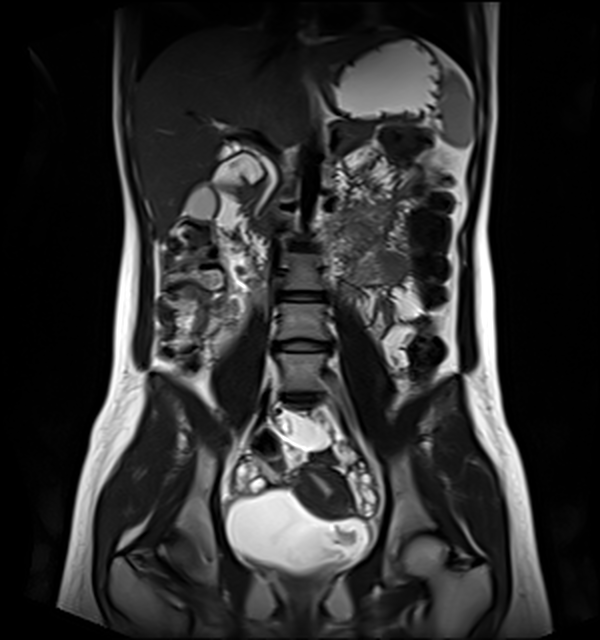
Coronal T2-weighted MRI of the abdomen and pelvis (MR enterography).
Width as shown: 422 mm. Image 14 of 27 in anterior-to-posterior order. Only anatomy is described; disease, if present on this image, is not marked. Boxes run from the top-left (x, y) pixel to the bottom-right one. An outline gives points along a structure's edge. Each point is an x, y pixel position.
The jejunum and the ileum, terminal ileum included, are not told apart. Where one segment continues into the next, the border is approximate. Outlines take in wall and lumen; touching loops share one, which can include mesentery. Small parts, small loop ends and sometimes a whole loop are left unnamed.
This slice shows the stomach, the duodenum, the small bowel on both sides of the midline, the cecum on the patient's right, the ascending colon on the patient's right, the transverse colon on the patient's left, the descending colon on the patient's left and the sigmoid colon.
The stomach occupies box (324, 36) to (443, 123).
The duodenum lies in 2 separate regions: outline 236,150 257,154 267,172 259,185 239,190 239,197 251,214 251,225 269,240 267,263 261,277 246,248 239,241 222,235 212,223 216,207 212,172 218,160; box (332, 160) to (349, 207).
The small bowel lies in 4 separate regions: outline 216,232 235,242 245,252 247,261 255,270 255,277 245,282 249,286 249,293 245,296 245,309 239,323 226,323 226,316 222,311 219,327 209,339 201,342 200,347 202,328 212,317 210,296 228,291 228,274 224,273 226,268 218,263 218,258 214,255 218,248 212,243 212,236; box (230, 456) to (265, 495); outline 274,400 279,400 282,408 306,416 318,404 323,404 333,414 335,425 345,436 345,445 361,450 369,460 377,486 377,511 371,519 362,519 358,515 346,480 332,471 338,458 332,453 331,445 317,451 312,449 309,459 294,465 289,481 284,481 288,475 286,450 282,447 278,430 273,425 266,425 266,414; outline 366,142 375,144 400,166 408,162 419,164 423,170 423,183 433,186 427,199 407,216 409,269 421,292 423,307 431,315 417,322 417,329 407,344 409,363 403,373 388,371 390,366 378,338 368,329 360,312 344,303 336,284 326,277 328,250 322,245 322,224 334,212 350,209 350,178 340,158.
The cecum lies at box (156, 288) to (211, 373).
The ascending colon occupies outline 178,216 207,220 215,228 211,243 217,248 213,252 215,261 225,274 225,291 208,291 202,295 199,287 192,287 172,289 160,295 158,242.
The transverse colon lies at box (408, 192) to (455, 311).
The descending colon lies in 2 separate regions: box (378, 124) to (433, 165); box (436, 174) to (455, 185).
The sigmoid colon lies in 3 separate regions: outline 266,426 273,426 277,430 281,447 285,450 285,455 281,456 283,471 275,475 270,473 266,462 250,449 252,438; outline 330,446 331,453 337,458 335,463 316,463 310,459 312,450 317,452; box (406, 316) to (447, 389).